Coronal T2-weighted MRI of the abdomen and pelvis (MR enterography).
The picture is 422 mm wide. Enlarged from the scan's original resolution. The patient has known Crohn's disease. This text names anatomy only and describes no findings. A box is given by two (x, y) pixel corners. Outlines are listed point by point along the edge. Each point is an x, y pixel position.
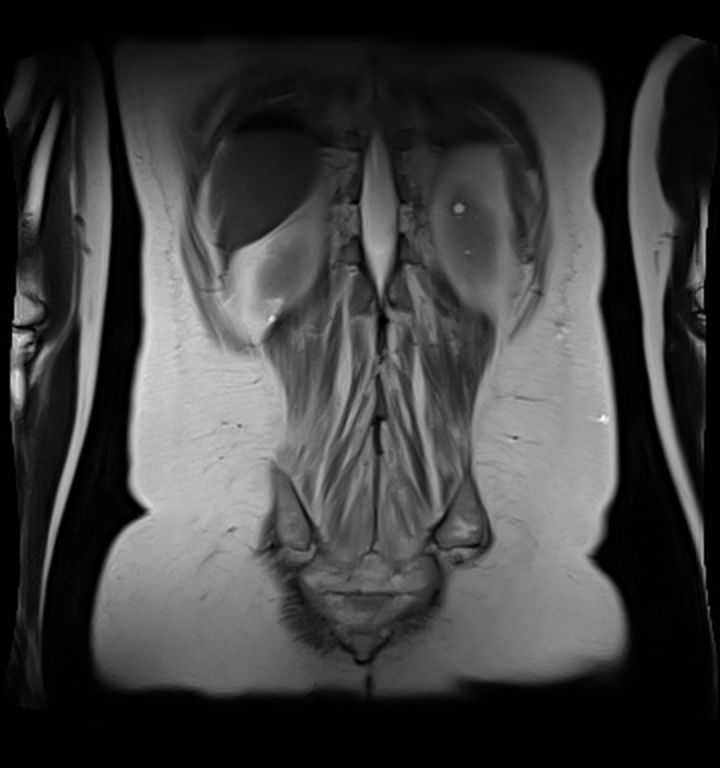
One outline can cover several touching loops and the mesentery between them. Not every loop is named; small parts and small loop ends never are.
This image shows no part of the stomach, small intestine, colon or rectum.